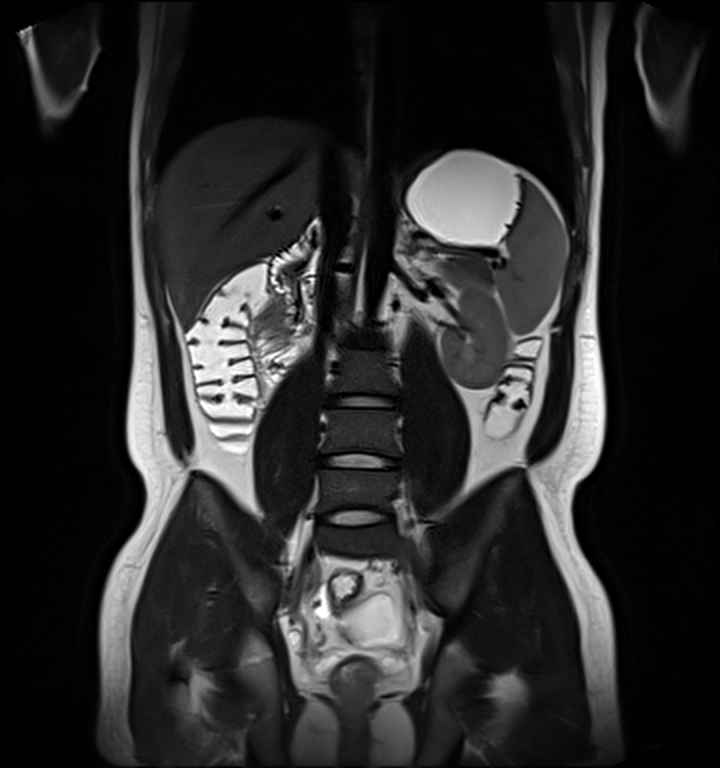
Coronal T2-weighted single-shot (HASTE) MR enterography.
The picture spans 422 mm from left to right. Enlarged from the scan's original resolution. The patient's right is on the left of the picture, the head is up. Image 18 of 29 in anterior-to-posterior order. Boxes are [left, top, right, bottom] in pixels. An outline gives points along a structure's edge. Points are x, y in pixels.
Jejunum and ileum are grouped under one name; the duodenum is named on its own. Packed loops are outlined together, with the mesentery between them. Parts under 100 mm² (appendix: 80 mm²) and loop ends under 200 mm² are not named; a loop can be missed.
This slice shows the stomach on the left side, the duodenum on the right side, the small intestine (jejunum and ileum), the ascending colon on the right side, the descending colon on the left side, the sigmoid colon and the rectum.
The stomach lies at box [402, 148, 523, 249].
The duodenum lies at box [268, 216, 319, 337].
The small intestine (jejunum and ileum) lies in 2 separate regions: box [252, 324, 297, 385]; box [308, 582, 329, 619].
The ascending colon is seen at box [182, 262, 267, 453].
The descending colon lies at outline 528,336 539,336 543,340 541,353 535,362 531,403 511,435 492,439 482,429 486,402 494,393 512,346.
The sigmoid colon is seen at box [326, 570, 401, 651].
Rectum: box [328, 656, 377, 707].